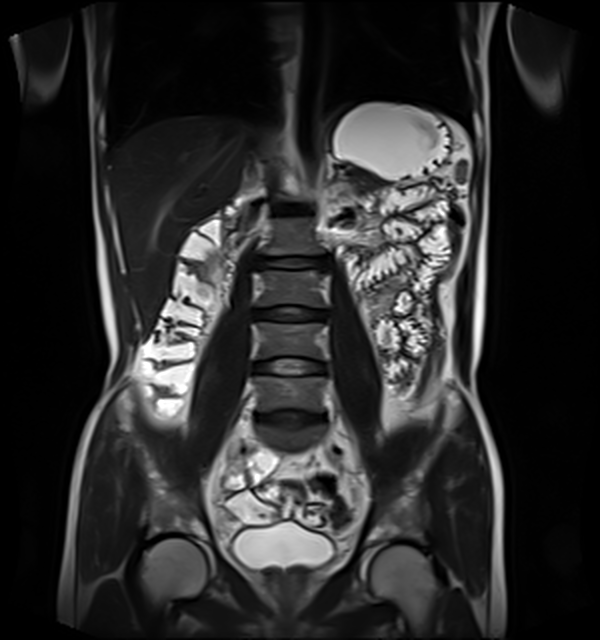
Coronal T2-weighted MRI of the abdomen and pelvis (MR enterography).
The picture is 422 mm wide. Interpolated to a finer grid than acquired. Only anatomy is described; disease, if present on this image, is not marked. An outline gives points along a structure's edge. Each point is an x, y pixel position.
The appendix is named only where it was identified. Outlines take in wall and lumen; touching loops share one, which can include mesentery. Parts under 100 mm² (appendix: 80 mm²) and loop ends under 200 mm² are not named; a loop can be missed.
This slice shows the stomach on the left side, the duodenum on the right side, the small bowel on both sides, the cecum on the right side, the ascending colon on the right side, the descending colon on the left side and the sigmoid colon.
The stomach lies at outline 368,100 415,104 435,112 449,126 453,136 449,163 423,183 386,183 363,169 336,161 328,151 332,126 346,110.
The duodenum occupies outline 236,196 245,196 247,201 235,218 233,227 223,234 223,247 229,250 229,255 235,262 235,271 231,283 222,289 220,212.
The small bowel appears in 2 parts: outline 260,448 267,448 279,456 279,465 271,479 279,482 282,490 289,492 300,504 321,502 327,514 327,523 323,527 306,529 291,519 267,527 248,527 232,519 222,507 222,476 243,470 246,458; outline 416,184 435,184 447,192 447,229 457,259 451,277 439,288 443,335 438,331 433,336 409,397 402,399 388,387 382,375 370,329 370,316 346,279 342,252 364,239 364,216 358,202 366,194.
The cecum lies at outline 156,394 181,398 183,405 171,417 160,415 148,399.
The ascending colon lies at outline 214,216 221,222 221,251 203,274 203,279 213,288 213,299 205,310 205,327 197,338 191,385 183,399 163,393 146,397 142,391 144,378 140,371 138,346 152,331 158,312 170,295 180,246 192,230.
The descending colon lies in 2 separate regions: outline 436,334 439,334 445,342 443,369 437,377 434,377 427,384 421,401 416,403 412,396 420,381 424,364 428,359 428,350; outline 452,204 461,208 465,218 457,255 454,253 448,229 448,214.
The sigmoid colon is seen at outline 318,472 329,472 337,478 337,491 351,510 351,523 339,533 330,527 326,508 322,505 325,499 308,491 307,499 298,501 289,489 280,487 280,480 286,478 299,480 305,486 306,480.